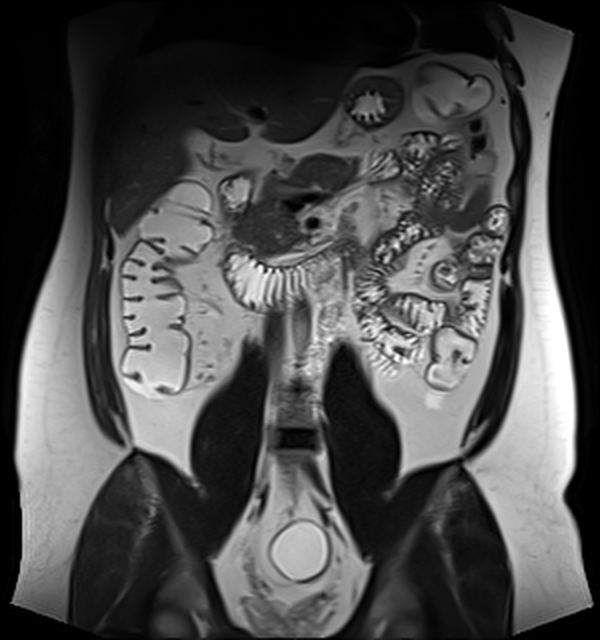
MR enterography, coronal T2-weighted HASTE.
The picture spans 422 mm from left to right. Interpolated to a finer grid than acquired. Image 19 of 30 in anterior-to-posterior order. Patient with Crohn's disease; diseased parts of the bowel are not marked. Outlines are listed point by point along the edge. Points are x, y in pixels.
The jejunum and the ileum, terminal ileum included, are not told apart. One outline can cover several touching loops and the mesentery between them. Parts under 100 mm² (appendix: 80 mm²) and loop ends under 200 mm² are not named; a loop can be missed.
The stomach lies at outline 374,74 397,78 405,90 405,103 399,115 387,125 364,129 348,117 344,96 358,78.
The duodenum appears in 2 parts: outline 240,170 251,170 255,174 255,191 251,203 241,213 224,215 216,186 224,176; outline 356,198 359,205 351,214 357,222 355,251 343,258 341,269 331,279 320,283 293,305 276,307 265,313 250,311 234,301 220,271 224,250 230,242 249,248 266,264 295,264 340,237 340,210.
The small intestine (jejunum and ileum) lies at outline 414,130 457,132 465,146 461,171 467,183 487,186 489,203 503,204 509,210 509,219 493,262 487,323 481,333 477,337 468,335 453,323 436,327 425,338 425,357 413,365 404,365 390,379 380,377 368,365 366,348 360,339 360,326 352,311 352,268 362,255 362,248 367,248 380,232 393,228 398,216 412,207 412,198 406,197 395,183 368,181 368,156 374,150 397,148 402,136, minus the area inside outline 440,236 449,240 451,253 431,264 429,283 438,292 457,290 457,301 432,299 415,291 392,291 388,278 406,267 406,254 410,248 424,240 and outline 448,312 451,312 451,315 453,316 451,321 446,321 446,314.
The ascending colon is seen at outline 180,180 197,180 211,192 213,207 209,221 215,235 193,263 175,268 175,277 183,286 187,302 183,327 191,336 187,385 177,395 148,399 130,391 118,369 120,356 126,347 118,268 136,241 140,218.
Transverse colon: outline 428,60 439,60 472,74 485,74 493,82 493,99 481,111 460,113 451,119 418,119 410,105 412,80 416,68.
The descending colon appears in 2 parts: outline 444,324 453,324 475,338 477,351 463,379 447,392 439,407 432,409 426,405 428,384 424,372 430,363 430,336; outline 472,112 479,112 485,118 497,156 489,185 470,185 462,171 466,146 458,124 452,118.
Sigmoid colon: outline 300,518 319,524 329,534 333,548 331,563 325,573 309,583 288,581 268,559 268,544 272,536 288,522.